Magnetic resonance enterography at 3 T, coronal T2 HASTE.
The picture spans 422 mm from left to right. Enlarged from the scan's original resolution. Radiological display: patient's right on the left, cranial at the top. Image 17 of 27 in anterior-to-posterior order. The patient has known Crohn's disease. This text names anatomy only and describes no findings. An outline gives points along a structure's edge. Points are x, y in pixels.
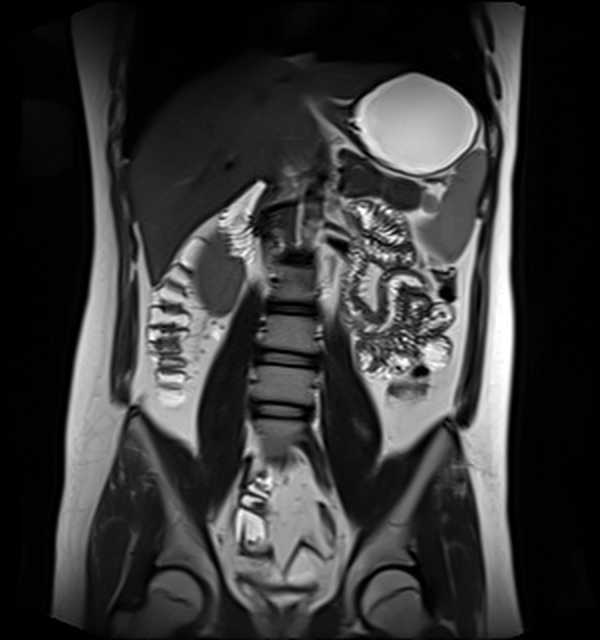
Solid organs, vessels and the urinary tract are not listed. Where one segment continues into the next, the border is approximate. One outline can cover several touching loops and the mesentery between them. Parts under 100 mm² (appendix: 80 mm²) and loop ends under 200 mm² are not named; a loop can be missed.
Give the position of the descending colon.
Outline 418,364 423,364 429,370 425,378 429,386 427,393 423,397 415,399 388,397 386,395 388,384 413,382 412,370; outline 450,266 457,270 457,297 455,301 448,303 438,295 440,284 430,270 445,270.
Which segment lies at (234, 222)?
Duodenum.
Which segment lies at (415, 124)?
Stomach.
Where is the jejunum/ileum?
Outline 262,470 271,472 275,485 267,500 267,539 261,549 250,551 240,547 234,539 230,518 238,505 240,492; outline 358,200 381,200 405,216 417,252 415,269 427,278 427,293 432,300 445,302 453,308 455,319 445,330 445,335 451,340 451,357 443,369 430,371 423,363 416,363 409,373 391,379 372,377 360,371 354,349 356,338 346,323 342,303 342,278 348,269 346,256 358,235 356,226 342,206, minus the area inside outline 370,266 375,266 381,270 375,284 375,305 370,305 366,301 368,299 368,280 366,278.
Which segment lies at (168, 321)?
Ascending colon.
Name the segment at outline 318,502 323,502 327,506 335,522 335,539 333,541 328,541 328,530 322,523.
Sigmoid colon.
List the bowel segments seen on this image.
The slice passes through the stomach to the left of the midline, the duodenum, the jejunum/ileum on both sides of the midline, the ascending colon to the right of the midline, the descending colon to the left of the midline and the sigmoid colon.